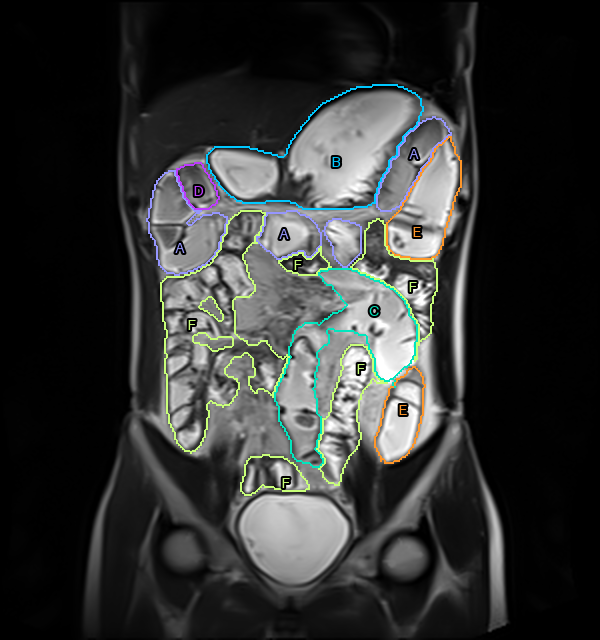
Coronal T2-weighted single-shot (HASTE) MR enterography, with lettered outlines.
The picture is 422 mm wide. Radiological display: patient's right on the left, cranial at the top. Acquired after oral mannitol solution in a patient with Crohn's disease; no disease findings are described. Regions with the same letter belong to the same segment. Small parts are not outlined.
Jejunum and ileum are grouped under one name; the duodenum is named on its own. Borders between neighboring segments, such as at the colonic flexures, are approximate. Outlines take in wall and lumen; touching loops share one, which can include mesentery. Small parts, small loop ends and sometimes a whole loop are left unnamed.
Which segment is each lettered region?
A: transverse colon
B: stomach
C: sigmoid colon
D: ascending colon
E: descending colon
F: small intestine